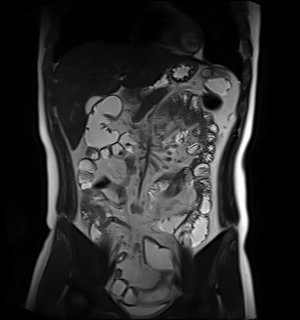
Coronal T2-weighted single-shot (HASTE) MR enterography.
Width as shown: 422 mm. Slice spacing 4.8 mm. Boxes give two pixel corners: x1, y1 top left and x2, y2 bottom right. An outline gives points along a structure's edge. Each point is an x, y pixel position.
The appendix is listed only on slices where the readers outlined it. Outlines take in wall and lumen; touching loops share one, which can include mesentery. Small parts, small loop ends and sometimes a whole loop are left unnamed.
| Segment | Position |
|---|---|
| stomach | outline 186,56 195,59 198,66 196,72 190,79 185,82 176,82 172,80 169,86 156,89 141,99 138,99 135,95 129,95 130,92 153,82 163,73 167,73 177,61 |
| small intestine (jejunum and ileum) | outline 124,132 130,132 134,134 139,140 139,145 134,148 133,153 131,155 134,159 135,171 131,174 127,172 127,166 123,157 100,157 94,162 96,169 93,173 92,182 94,183 103,176 105,176 113,184 122,185 125,189 126,201 123,205 121,205 115,189 110,185 101,190 105,195 106,199 101,200 91,194 89,202 89,198 87,196 83,197 84,193 79,187 77,181 77,164 82,158 86,156 86,150 88,147 99,150 110,146 118,141 120,135; outline 90,204 101,206 103,208 106,217 116,218 116,220 111,221 107,225 103,231 103,234 97,242 92,241 88,234 89,218 91,214; outline 118,268 121,270 120,277 125,279 129,286 140,289 153,288 160,280 162,272 172,272 173,278 169,285 167,297 162,301 154,303 137,303 133,305 125,304 118,296 113,294 111,291 111,285 116,276 116,269; box x1=114 y1=251 x2=127 y2=262; outline 184,90 188,90 199,96 201,108 212,114 213,120 218,126 214,158 207,166 211,200 210,209 206,214 209,216 208,227 204,239 191,248 184,247 177,240 173,232 160,231 158,229 157,221 158,219 165,216 175,216 180,211 187,214 196,210 196,191 193,181 197,177 190,166 195,156 186,152 186,147 183,143 176,143 173,139 179,131 183,129 191,130 196,125 187,126 180,117 170,116 168,112 162,108 163,103 172,94, not counting the area inside outline 191,136 196,138 196,140 192,140 191,139 |
| cecum | box x1=81 y1=197 x2=90 y2=220 |
| transverse colon | box x1=84 y1=95 x2=123 y2=149; box x1=200 y1=68 x2=232 y2=96 |
| descending colon | box x1=202 y1=92 x2=222 y2=110 |
| sigmoid colon | box x1=142 y1=236 x2=174 y2=270; outline 185,166 188,166 190,168 193,178 191,180 188,180 184,176 182,178 182,192 174,195 167,195 164,191 163,193 159,195 156,201 150,200 148,198 148,190 160,175 167,175 172,177 |